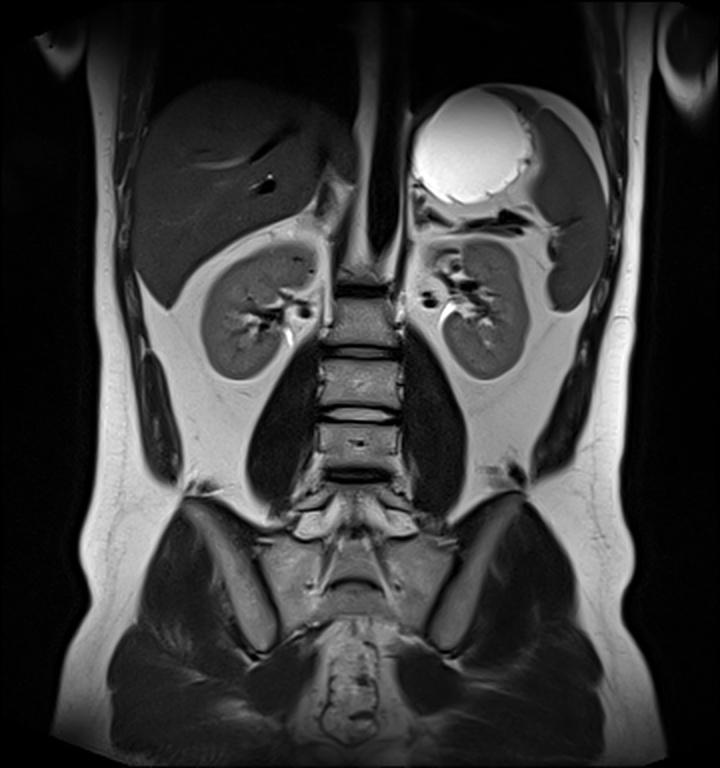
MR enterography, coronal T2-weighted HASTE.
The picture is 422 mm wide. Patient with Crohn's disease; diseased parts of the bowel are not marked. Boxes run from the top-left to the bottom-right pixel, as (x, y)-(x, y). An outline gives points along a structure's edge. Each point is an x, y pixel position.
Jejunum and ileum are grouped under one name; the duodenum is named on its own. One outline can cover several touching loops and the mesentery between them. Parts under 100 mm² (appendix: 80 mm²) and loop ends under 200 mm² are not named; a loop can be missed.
The slice passes through the stomach on the left side and the rectum.
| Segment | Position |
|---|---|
| stomach | box (404, 86)-(535, 207) |
| rectum | box (318, 642)-(379, 749) |